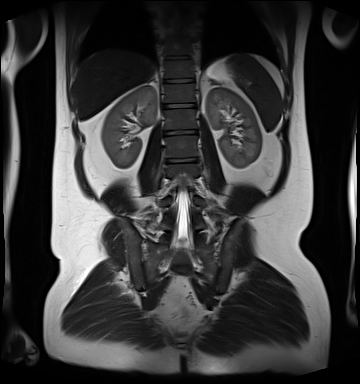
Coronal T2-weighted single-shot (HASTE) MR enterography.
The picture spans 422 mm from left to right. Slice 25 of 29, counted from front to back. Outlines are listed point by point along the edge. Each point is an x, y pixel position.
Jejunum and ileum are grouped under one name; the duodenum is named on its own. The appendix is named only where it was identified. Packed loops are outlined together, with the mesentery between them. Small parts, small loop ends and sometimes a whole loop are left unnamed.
The stomach is seen at outline (222, 58) (226, 59) (227, 65) (232, 72) (231, 80) (227, 83) (218, 82) (208, 77) (205, 72) (206, 68) (211, 63).